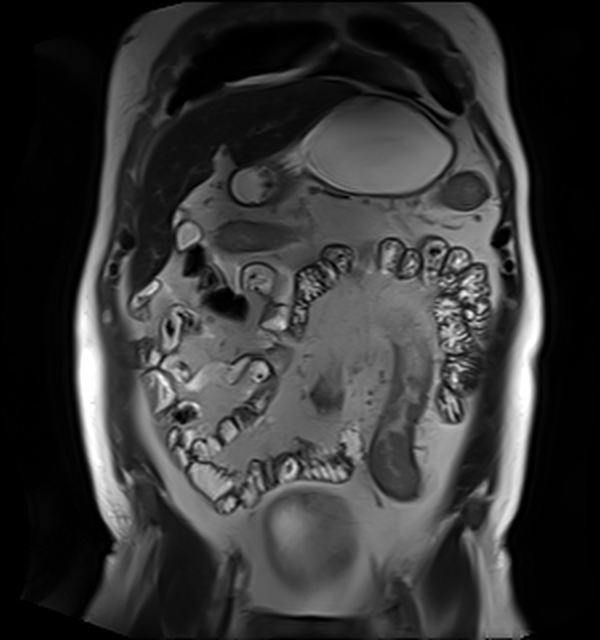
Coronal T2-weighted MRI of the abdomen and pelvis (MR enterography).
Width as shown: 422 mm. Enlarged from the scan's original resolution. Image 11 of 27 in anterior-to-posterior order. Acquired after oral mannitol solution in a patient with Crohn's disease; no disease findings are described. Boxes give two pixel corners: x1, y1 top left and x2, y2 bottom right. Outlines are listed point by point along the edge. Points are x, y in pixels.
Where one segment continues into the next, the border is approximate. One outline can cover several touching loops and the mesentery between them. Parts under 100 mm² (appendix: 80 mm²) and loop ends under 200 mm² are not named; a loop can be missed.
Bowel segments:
- Stomach: outline 360,92 405,100 423,110 453,136 457,146 455,161 427,191 399,199 348,195 310,177 265,207 246,207 232,199 228,178 234,170 279,160 318,118 338,102
- Small intestine: outline 154,278 161,282 161,287 149,300 149,319 134,319 128,311 128,298; outline 184,220 201,224 199,241 205,248 205,263 215,264 230,284 234,268 248,262 267,262 291,278 300,268 315,262 326,244 347,244 354,250 363,250 393,236 415,248 424,236 435,234 450,246 467,248 474,262 487,266 491,315 481,336 475,387 463,398 463,419 455,425 444,423 434,405 444,359 444,352 438,345 436,322 430,311 438,286 419,277 398,279 391,273 380,273 375,269 359,277 340,275 331,289 309,304 309,317 301,339 285,331 279,334 279,343 289,352 289,361 273,380 275,395 265,413 257,423 244,427 211,461 235,472 237,481 241,482 252,458 267,460 282,452 293,452 296,438 322,448 333,448 338,443 338,434 344,428 355,426 361,432 367,450 365,463 356,465 345,483 296,479 266,491 253,507 218,513 170,459 164,445 164,430 150,411 142,381 142,366 138,361 138,342 142,338 155,340 160,320 168,308 172,304 183,304 201,320 199,333 186,333 177,348 179,359 192,372 212,360 233,362 244,354 263,354 258,339 258,320 268,300 253,291 244,291 247,313 243,321 218,315 209,305 204,305 202,296 210,290 198,287 199,277 182,275 186,250 176,249 176,226, excluding the area inside outline 244,376 255,384 255,389 241,405 234,407 229,415 224,415 211,433 206,433 198,423 202,417 200,402 189,397 180,397 176,389 176,386 183,386 188,392 199,392 208,382 222,388 235,388 238,380
- Transverse colon: box x1=214 y1=222 x2=293 y2=251; box x1=432 y1=170 x2=491 y2=211
- Sigmoid colon: box x1=310 y1=376 x2=345 y2=417; box x1=366 y1=338 x2=431 y2=505